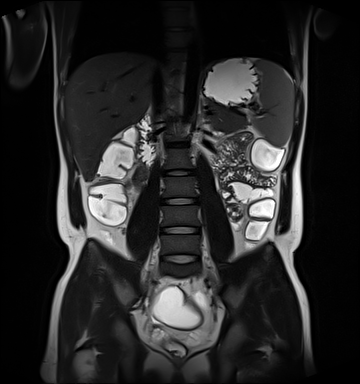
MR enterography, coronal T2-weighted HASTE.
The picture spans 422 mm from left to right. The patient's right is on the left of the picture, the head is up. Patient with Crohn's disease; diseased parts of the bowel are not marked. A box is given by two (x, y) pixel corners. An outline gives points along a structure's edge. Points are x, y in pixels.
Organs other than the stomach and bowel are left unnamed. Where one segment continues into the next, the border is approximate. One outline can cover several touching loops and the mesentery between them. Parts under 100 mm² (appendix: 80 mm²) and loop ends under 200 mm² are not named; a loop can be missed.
{"stomach": "box (202, 56)-(260, 106)", "duodenum": "box (135, 112)-(156, 168)", "small intestine": "outline (240, 131) (250, 131) (253, 134) (253, 137) (245, 150) (247, 161) (263, 175) (276, 176) (276, 183) (273, 187) (271, 197) (259, 198) (244, 206) (239, 227) (235, 229) (230, 223) (225, 201) (219, 191) (217, 178) (211, 168) (211, 159) (220, 141) (220, 138) (217, 135) (218, 132) (230, 135)", "ascending colon": "box (87, 126)-(136, 227)", "descending colon": "box (244, 198)-(276, 248); box (250, 138)-(285, 172)", "sigmoid colon": "outline (169, 284) (177, 285) (184, 291) (182, 291) (181, 294) (170, 304) (167, 312) (168, 318) (164, 324) (153, 317) (151, 307) (158, 292); box (192, 291)-(206, 308)", "rectum": "box (162, 338)-(188, 358); outline (182, 292) (186, 294) (203, 315) (202, 324) (193, 330) (178, 330) (165, 324) (169, 318) (168, 312) (171, 304) (182, 294)"}